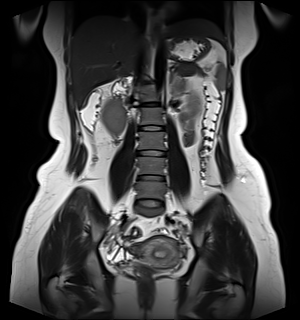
Coronal T2-weighted MRI of the abdomen and pelvis (MR enterography).
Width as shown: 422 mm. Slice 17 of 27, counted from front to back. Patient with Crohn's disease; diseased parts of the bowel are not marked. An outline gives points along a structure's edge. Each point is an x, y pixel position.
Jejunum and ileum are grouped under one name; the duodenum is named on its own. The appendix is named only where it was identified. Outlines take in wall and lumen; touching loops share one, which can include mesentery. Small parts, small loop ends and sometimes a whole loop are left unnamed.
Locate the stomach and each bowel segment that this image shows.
The slice passes through the stomach on the left side, the duodenum on the right side, the small intestine (jejunum and ileum) on both sides, the ascending colon on the right side, the transverse colon on the right side, the descending colon on the left side, the sigmoid colon and the rectum.
The stomach occupies outline (183, 36) (195, 36) (209, 41) (210, 47) (206, 55) (191, 61) (181, 61) (178, 59) (169, 58) (167, 54) (169, 43) (172, 40).
The duodenum is seen at outline (121, 79) (125, 79) (130, 88) (125, 100) (127, 108) (130, 112) (129, 116) (127, 115) (127, 110) (123, 105) (123, 99) (120, 96) (114, 98) (111, 91) (114, 82).
The small intestine (jejunum and ileum) appears in 2 parts: outline (112, 231) (114, 233) (116, 241) (123, 248) (125, 248) (135, 255) (133, 259) (117, 264) (111, 264) (105, 260) (107, 252) (106, 241); outline (190, 120) (194, 122) (192, 128) (195, 132) (194, 143) (192, 145) (185, 147) (184, 134) (188, 131) (187, 125).
The ascending colon occupies outline (88, 105) (93, 105) (95, 108) (100, 108) (98, 118) (95, 123) (94, 132) (92, 134) (91, 138) (87, 134) (79, 116) (79, 112).
The transverse colon lies at outline (98, 88) (100, 88) (102, 91) (102, 94) (100, 97) (101, 104) (95, 107) (93, 104) (87, 105) (87, 100) (90, 94).
The descending colon lies at outline (212, 57) (216, 57) (216, 61) (213, 69) (213, 83) (220, 92) (222, 101) (220, 104) (221, 109) (218, 115) (216, 128) (213, 135) (212, 148) (209, 153) (207, 154) (210, 156) (210, 159) (202, 166) (206, 167) (207, 174) (205, 177) (206, 184) (202, 185) (199, 182) (200, 179) (202, 178) (199, 174) (199, 170) (201, 167) (199, 160) (201, 158) (197, 153) (197, 148) (202, 137) (200, 132) (203, 127) (201, 121) (205, 111) (205, 98) (203, 94) (203, 87) (201, 84) (205, 80) (207, 80) (211, 75) (209, 71) (206, 72) (206, 69) (204, 67) (211, 62) (210, 59).
Sigmoid colon: outline (134, 226) (137, 226) (140, 228) (142, 234) (141, 237) (139, 238) (131, 237) (130, 228).
The rectum is seen at outline (138, 265) (144, 265) (150, 271) (150, 276) (147, 278) (145, 278) (142, 275) (136, 277) (133, 274) (133, 269).